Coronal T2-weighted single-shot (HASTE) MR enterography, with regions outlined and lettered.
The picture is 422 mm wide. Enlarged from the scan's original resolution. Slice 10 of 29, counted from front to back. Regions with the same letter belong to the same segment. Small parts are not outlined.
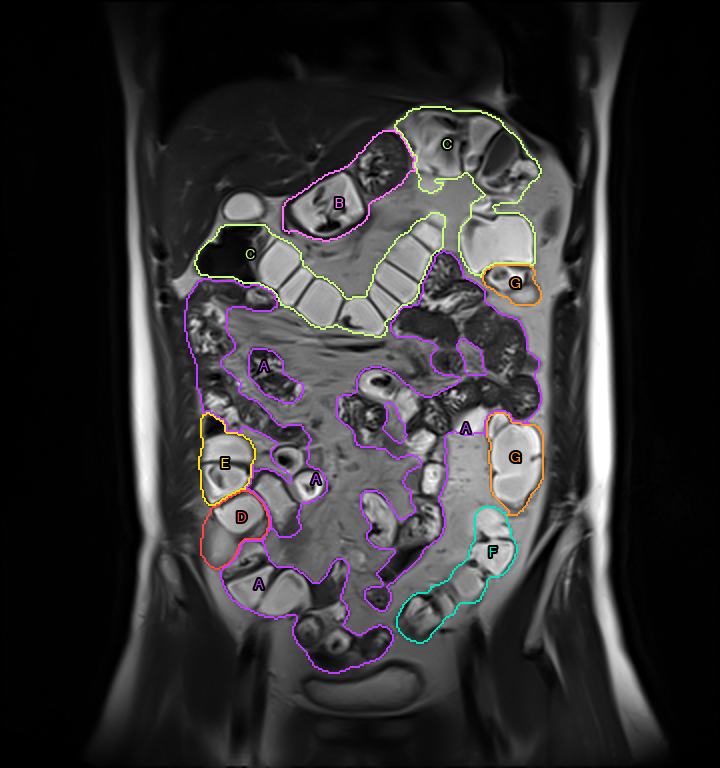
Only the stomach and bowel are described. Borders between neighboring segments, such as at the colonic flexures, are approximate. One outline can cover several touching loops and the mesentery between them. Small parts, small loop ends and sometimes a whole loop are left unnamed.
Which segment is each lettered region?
A: small intestine
B: stomach
C: transverse colon
D: cecum
E: ascending colon
F: sigmoid colon
G: descending colon